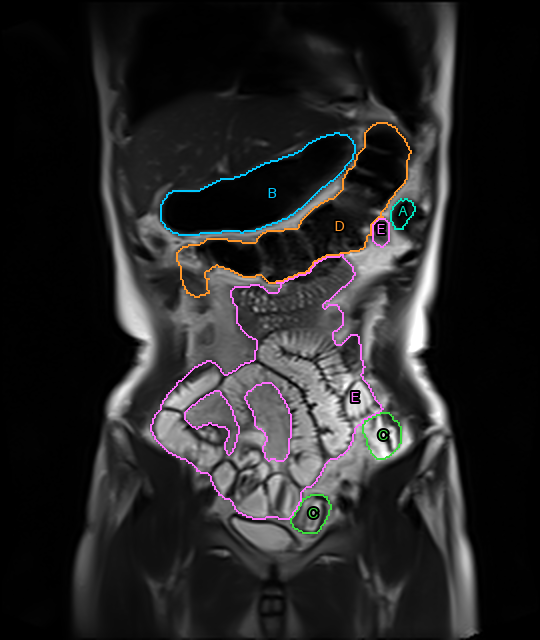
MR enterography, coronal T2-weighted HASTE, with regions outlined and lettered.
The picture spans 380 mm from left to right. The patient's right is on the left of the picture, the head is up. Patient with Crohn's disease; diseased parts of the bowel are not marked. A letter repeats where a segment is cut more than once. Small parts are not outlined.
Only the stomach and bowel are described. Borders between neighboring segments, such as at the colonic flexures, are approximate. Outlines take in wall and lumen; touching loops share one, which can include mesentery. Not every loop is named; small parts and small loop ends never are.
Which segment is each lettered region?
A: descending colon
B: stomach
C: sigmoid colon
D: transverse colon
E: small bowel